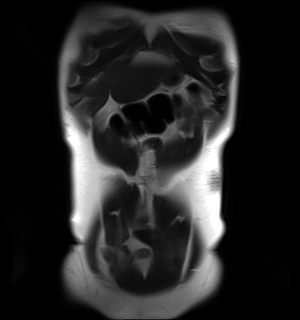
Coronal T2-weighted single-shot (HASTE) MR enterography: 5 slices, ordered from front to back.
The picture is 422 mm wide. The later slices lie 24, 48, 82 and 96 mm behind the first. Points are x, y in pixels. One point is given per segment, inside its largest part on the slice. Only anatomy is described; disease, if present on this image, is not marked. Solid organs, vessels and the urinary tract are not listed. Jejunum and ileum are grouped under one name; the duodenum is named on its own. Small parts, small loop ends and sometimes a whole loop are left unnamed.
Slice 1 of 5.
Stomach (175, 78), small bowel (119, 241), transverse colon (152, 117), sigmoid colon (145, 235).
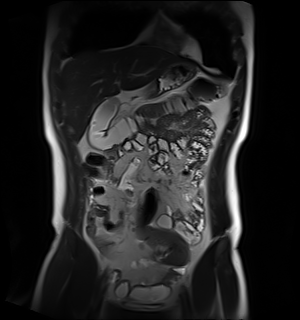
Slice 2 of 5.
Stomach (175, 75), small bowel (127, 146), transverse colon (100, 136), sigmoid colon (177, 255).
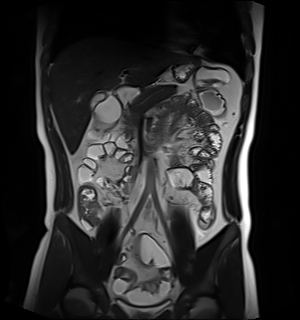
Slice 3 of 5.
Stomach (182, 70), duodenum (127, 93), small bowel (214, 138), cecum (84, 202), ascending colon (90, 191), transverse colon (106, 114), descending colon (212, 101), sigmoid colon (180, 178).
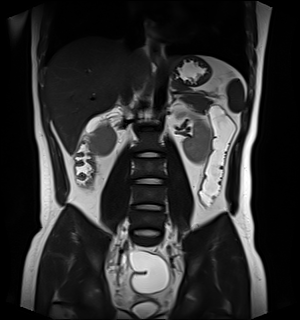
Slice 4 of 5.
Stomach (193, 71), duodenum (114, 116), ascending colon (85, 168), descending colon (224, 128), sigmoid colon (139, 260), rectum (157, 280).
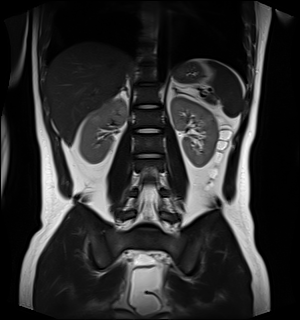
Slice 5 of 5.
Stomach (192, 72), descending colon (225, 131), sigmoid colon (142, 260), rectum (144, 281).
Summary: stomach on slices 1, 2, 3, 4 and 5; duodenum on slices 3 and 4; small bowel on slices 1, 2 and 3; cecum on slice 3; ascending colon on slices 3 and 4; transverse colon on slices 1, 2 and 3; descending colon on slices 3, 4 and 5; sigmoid colon on slices 1, 2, 3, 4 and 5; rectum on slices 4 and 5.